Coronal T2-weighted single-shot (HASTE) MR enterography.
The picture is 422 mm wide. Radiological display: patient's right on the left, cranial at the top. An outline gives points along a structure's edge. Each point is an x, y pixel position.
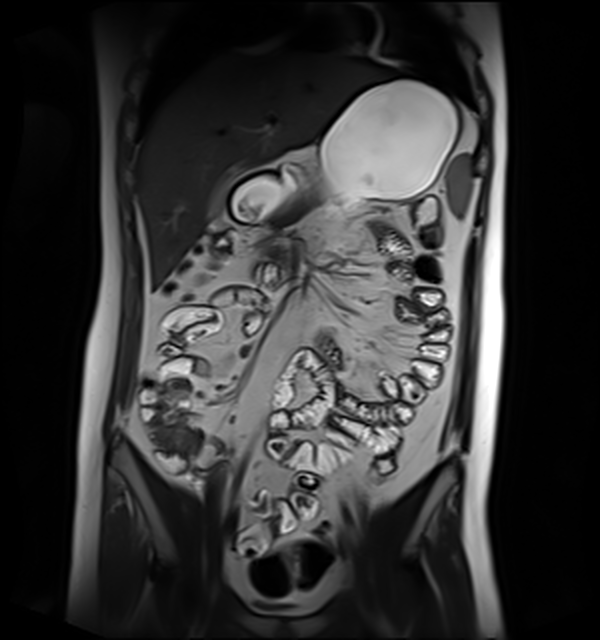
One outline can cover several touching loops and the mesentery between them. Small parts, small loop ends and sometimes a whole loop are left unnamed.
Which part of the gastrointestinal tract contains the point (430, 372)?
Small intestine.
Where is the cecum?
Outline 148,414 157,414 166,428 178,424 185,424 190,430 201,428 205,432 203,451 190,453 187,459 182,459 180,451 177,461 173,463 160,459 152,449 152,438 140,417.
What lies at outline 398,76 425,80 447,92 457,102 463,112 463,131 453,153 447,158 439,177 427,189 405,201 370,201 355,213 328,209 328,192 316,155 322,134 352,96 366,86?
Stomach.
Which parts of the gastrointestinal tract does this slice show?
Seen on this image: the stomach on both sides of the midline, the duodenum, the small intestine on both sides of the midline, the appendix to the right of the midline, the cecum to the right of the midline, the ascending colon to the right of the midline, the transverse colon to the right of the midline, the descending colon to the left of the midline and the sigmoid colon.